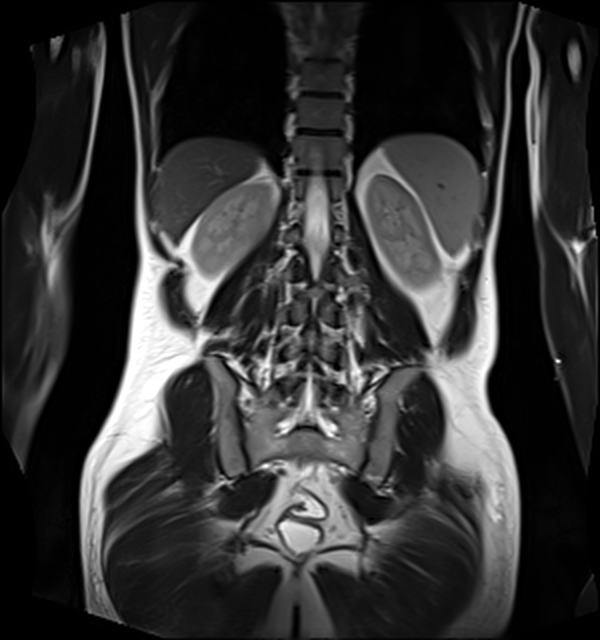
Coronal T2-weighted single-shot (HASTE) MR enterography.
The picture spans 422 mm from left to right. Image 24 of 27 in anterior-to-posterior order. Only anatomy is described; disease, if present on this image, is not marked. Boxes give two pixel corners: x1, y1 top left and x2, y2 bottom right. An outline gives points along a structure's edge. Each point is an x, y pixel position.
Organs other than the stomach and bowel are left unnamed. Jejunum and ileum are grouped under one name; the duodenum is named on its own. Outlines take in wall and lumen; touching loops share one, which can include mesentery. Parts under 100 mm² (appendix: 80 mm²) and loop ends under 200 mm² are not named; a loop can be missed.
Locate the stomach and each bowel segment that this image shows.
The slice passes through the rectum.
The rectum is seen at box x1=274 y1=484 x2=329 y2=559.